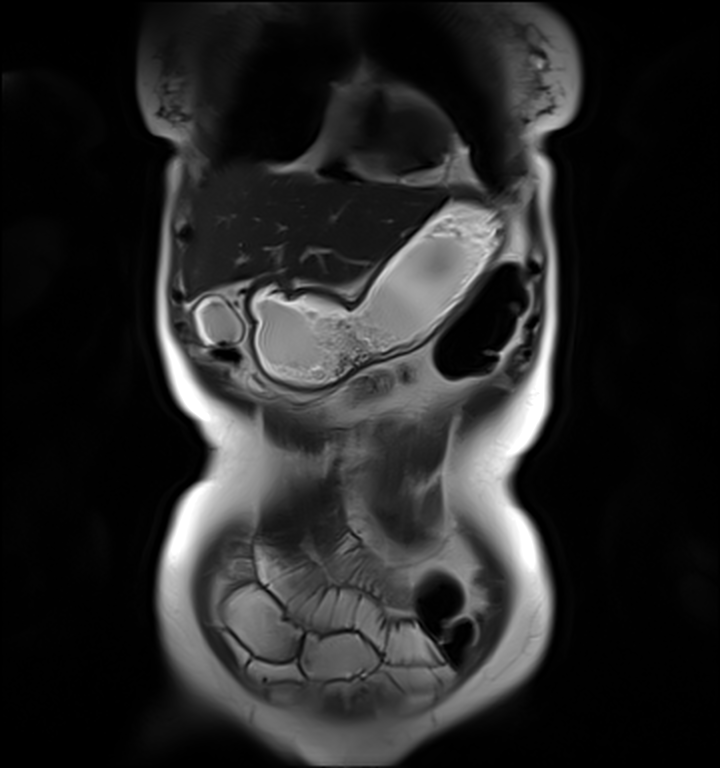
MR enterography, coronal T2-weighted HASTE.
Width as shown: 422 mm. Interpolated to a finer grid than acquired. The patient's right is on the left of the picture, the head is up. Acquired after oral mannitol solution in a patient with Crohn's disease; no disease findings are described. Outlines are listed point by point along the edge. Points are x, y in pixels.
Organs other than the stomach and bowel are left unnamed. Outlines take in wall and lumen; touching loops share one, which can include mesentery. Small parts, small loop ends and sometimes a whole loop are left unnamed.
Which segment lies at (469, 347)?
Transverse colon.
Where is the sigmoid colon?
Outline (432, 570) (449, 572) (461, 582) (463, 609) (475, 624) (475, 639) (461, 658) (461, 665) (455, 667) (426, 637) (412, 603) (418, 582).
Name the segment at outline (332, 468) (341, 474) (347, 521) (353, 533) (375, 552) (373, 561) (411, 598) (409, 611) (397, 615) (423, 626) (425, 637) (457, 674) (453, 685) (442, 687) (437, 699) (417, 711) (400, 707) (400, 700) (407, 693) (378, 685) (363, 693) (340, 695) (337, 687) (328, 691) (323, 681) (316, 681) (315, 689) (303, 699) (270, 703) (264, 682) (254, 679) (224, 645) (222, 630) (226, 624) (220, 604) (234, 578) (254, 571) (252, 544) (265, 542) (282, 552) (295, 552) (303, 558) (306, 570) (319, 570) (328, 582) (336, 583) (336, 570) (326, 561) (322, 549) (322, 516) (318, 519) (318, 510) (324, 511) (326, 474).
Small intestine.
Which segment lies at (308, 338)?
Stomach.
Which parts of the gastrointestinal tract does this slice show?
The slice passes through the stomach on both sides of the midline, the small intestine on both sides of the midline, the transverse colon on both sides of the midline and the sigmoid colon on the patient's left.